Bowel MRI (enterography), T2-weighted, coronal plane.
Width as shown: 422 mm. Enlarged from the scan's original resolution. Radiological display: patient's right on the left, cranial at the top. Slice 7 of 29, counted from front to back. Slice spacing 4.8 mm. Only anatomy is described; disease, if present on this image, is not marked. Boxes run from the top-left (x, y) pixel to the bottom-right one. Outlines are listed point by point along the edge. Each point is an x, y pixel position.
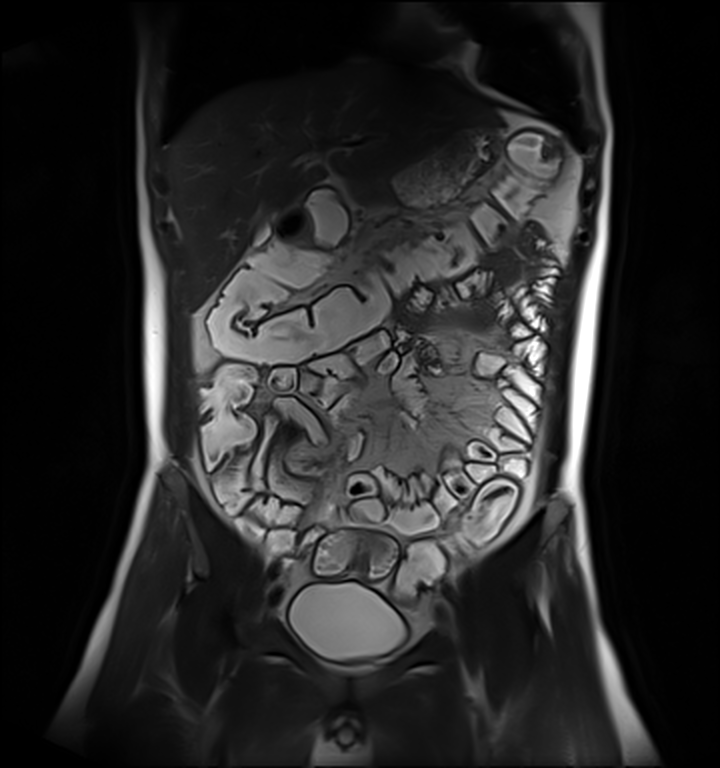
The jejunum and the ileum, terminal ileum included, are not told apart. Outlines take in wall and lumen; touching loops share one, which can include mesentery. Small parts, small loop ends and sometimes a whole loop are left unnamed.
Seen on this image: the stomach, the small intestine (jejunum and ileum) on both sides, the cecum on the right side, the ascending colon on the right side, the transverse colon on both sides, the descending colon on the left side and the sigmoid colon.
The stomach occupies box (388, 128) to (501, 215).
The small intestine (jejunum and ileum) lies in 2 separate regions: outline 526,220 537,220 545,228 563,268 549,310 545,395 527,477 492,475 433,535 404,539 385,525 336,527 317,538 305,559 291,563 270,557 259,543 242,537 214,501 208,478 228,460 258,449 262,430 248,410 272,397 264,385 264,370 299,366 369,336 412,288 469,274, minus the area inside outline 444,322 480,334 492,328 503,332 501,351 478,349 469,364 469,373 480,382 493,384 499,394 491,423 485,426 483,435 472,437 459,449 444,447 433,473 416,469 400,475 381,463 371,469 354,469 343,480 345,503 328,503 321,519 304,523 320,486 317,479 290,471 282,452 300,440 316,448 327,446 330,430 320,414 337,420 350,403 350,384 359,382 368,372 387,380 401,406 403,425 415,430 426,403 424,378 439,378 446,373 432,337 432,328; box (342, 428) to (367, 463).
The cecum lies at outline 244,412 249,412 259,424 257,449 228,459 217,471 206,475 198,459 198,422.
Ascending colon: box (196, 358) to (261, 421).
The transverse colon is seen at outline 526,126 543,128 563,143 557,148 555,165 529,213 485,254 475,269 453,279 412,287 395,302 389,317 375,331 339,351 312,357 299,365 260,369 243,359 220,357 212,349 204,318 218,292 252,252 268,247 274,235 274,218 286,206 301,200 308,188 329,184 341,192 351,210 351,235 325,256 325,271 305,291 290,295 280,312 311,304 336,284 355,286 388,250 463,220 470,204 488,193 490,184 504,169 506,138.
The descending colon lies in 2 separate regions: outline 496,474 505,474 521,482 521,503 505,529 489,545 454,559 440,536 449,534 456,527 460,514 478,486; outline 560,144 565,146 569,157 557,181 553,185 548,185 546,182 556,165 556,156 558,155.
The sigmoid colon is seen at box (308, 528) to (453, 607).